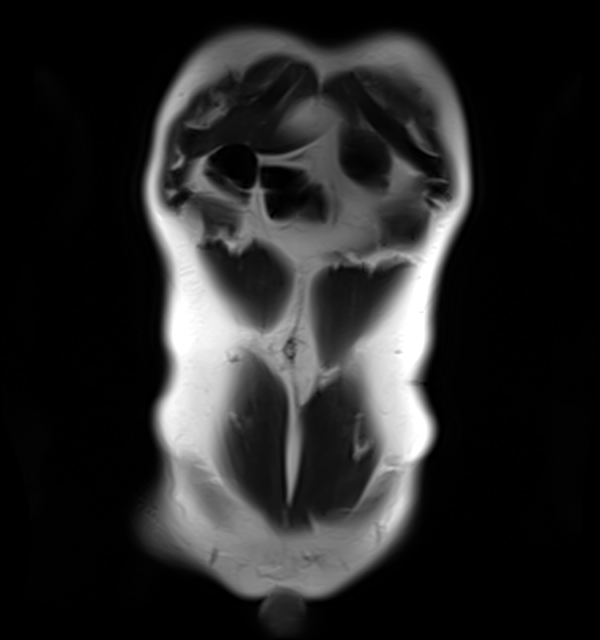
Bowel MRI (enterography), T2-weighted, coronal plane.
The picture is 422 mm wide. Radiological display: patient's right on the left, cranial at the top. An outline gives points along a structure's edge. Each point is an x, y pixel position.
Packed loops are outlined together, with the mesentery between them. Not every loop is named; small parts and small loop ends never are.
This slice shows the transverse colon on both sides of the midline.
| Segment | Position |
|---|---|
| transverse colon | outline (230, 142) (251, 148) (258, 166) (287, 166) (303, 170) (308, 184) (315, 182) (323, 188) (325, 219) (312, 221) (301, 215) (272, 219) (266, 213) (264, 190) (259, 181) (251, 188) (251, 199) (245, 205) (234, 203) (231, 197) (216, 189) (204, 175) (204, 160); outline (348, 130) (361, 130) (385, 146) (391, 165) (383, 191) (372, 191) (352, 181) (340, 167) (340, 138) |